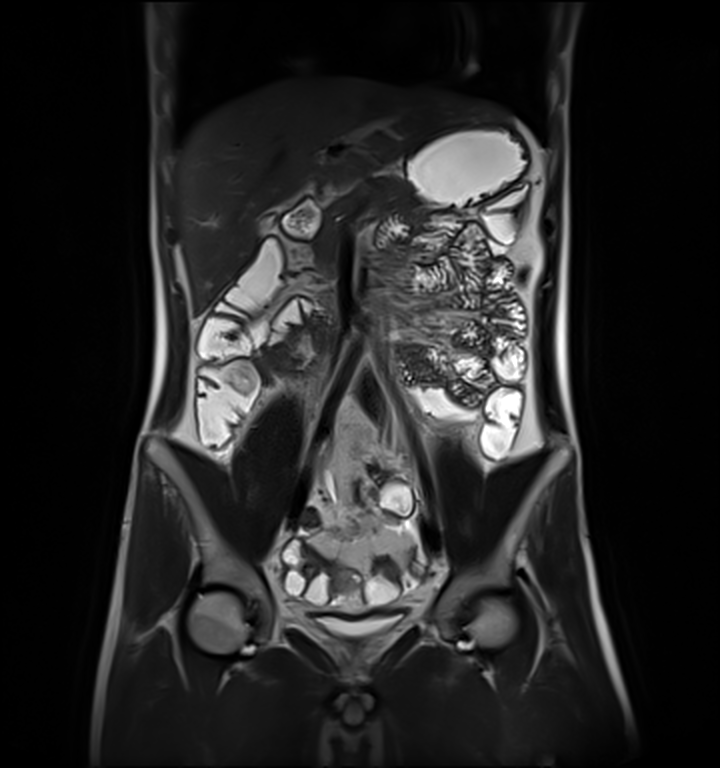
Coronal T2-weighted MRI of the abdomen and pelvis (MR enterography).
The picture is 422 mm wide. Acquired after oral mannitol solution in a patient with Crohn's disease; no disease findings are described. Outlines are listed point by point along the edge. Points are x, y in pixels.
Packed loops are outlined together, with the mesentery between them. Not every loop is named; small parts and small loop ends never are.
Seen on this image: the stomach to the left of the midline, the duodenum on both sides of the midline, the jejunum/ileum on both sides of the midline, the cecum to the right of the midline, the ascending colon to the right of the midline, the transverse colon on both sides of the midline, the descending colon to the left of the midline and the sigmoid colon to the left of the midline.
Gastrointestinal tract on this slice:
- Stomach: outline (486, 124) (507, 124) (523, 136) (531, 156) (529, 171) (499, 195) (465, 209) (436, 209) (422, 203) (404, 177) (404, 158) (442, 132)
- Duodenum: outline (302, 196) (311, 196) (323, 212) (321, 231) (309, 243) (290, 241) (278, 229) (278, 216); outline (328, 316) (335, 318) (335, 329) (327, 343) (316, 349) (314, 328) (320, 322) (327, 322); outline (392, 210) (415, 210) (421, 221) (411, 232) (413, 245) (405, 261) (393, 271) (376, 277) (370, 271) (370, 264) (384, 252) (372, 241) (374, 228) (378, 220)
- Jejunum/ileum: outline (294, 294) (313, 296) (323, 306) (323, 315) (305, 326) (309, 357) (297, 371) (262, 385) (254, 356) (266, 341) (270, 318); outline (396, 476) (407, 476) (415, 482) (417, 515) (413, 519) (419, 539) (433, 550) (421, 587) (385, 607) (357, 615) (314, 607) (288, 597) (280, 583) (280, 548) (294, 533) (306, 506) (319, 512) (321, 529) (305, 541) (328, 560) (351, 566) (364, 576) (370, 573) (372, 558) (378, 554) (389, 554) (400, 568) (406, 565) (416, 542) (395, 531) (386, 531) (394, 518) (376, 501) (384, 482); outline (430, 210) (451, 210) (466, 220) (479, 220) (489, 249) (494, 254) (505, 254) (513, 262) (515, 287) (527, 310) (527, 337) (523, 340) (527, 371) (519, 383) (494, 389) (485, 398) (481, 413) (454, 403) (441, 385) (418, 385) (406, 391) (400, 381) (396, 359) (400, 344) (417, 342) (449, 348) (450, 334) (476, 317) (475, 311) (444, 307) (443, 295) (414, 295) (408, 289) (410, 266) (420, 257) (412, 249) (412, 232) (422, 223) (422, 212)
- Cecum: outline (194, 412) (218, 428) (233, 430) (233, 445) (227, 461) (216, 459) (200, 445)
- Ascending colon: outline (268, 234) (281, 240) (287, 256) (285, 287) (255, 321) (210, 343) (207, 351) (196, 353) (194, 340) (204, 314) (236, 283); outline (226, 358) (249, 358) (247, 361) (261, 376) (261, 393) (255, 405) (233, 429) (218, 427) (194, 411) (194, 372) (198, 362) (215, 364)
- Transverse colon: outline (264, 312) (269, 329) (255, 355) (226, 357) (215, 363) (202, 363) (196, 359) (194, 352) (207, 352) (210, 344) (255, 322); outline (522, 182) (531, 184) (531, 193) (521, 229) (517, 239) (503, 253) (494, 253) (488, 245) (488, 234) (478, 219) (478, 210)
- Descending colon: outline (504, 386) (521, 386) (525, 394) (515, 443) (482, 441) (478, 432) (484, 423) (484, 402) (494, 390)
- Sigmoid colon: outline (418, 386) (445, 388) (454, 404) (477, 412) (477, 419) (471, 423) (454, 423) (428, 417) (420, 405) (422, 394) (408, 391); outline (478, 440) (513, 444) (513, 449) (503, 461) (488, 467) (480, 453)